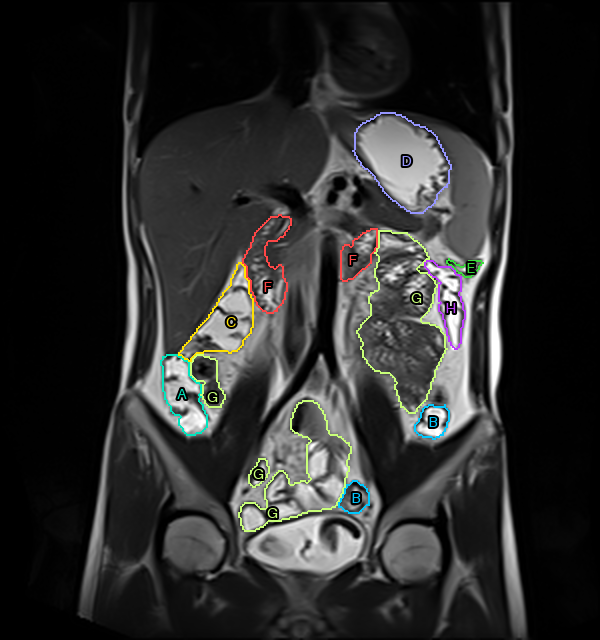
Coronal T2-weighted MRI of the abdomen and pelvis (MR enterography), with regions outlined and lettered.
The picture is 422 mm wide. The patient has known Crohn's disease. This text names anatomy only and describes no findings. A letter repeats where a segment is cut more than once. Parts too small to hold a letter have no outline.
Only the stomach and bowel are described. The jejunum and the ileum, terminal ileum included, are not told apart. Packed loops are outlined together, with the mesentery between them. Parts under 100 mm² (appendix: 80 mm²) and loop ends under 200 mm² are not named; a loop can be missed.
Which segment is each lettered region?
A: cecum
B: sigmoid colon
C: ascending colon
D: stomach
E: descending colon
F: duodenum
G: small intestine
H: transverse colon